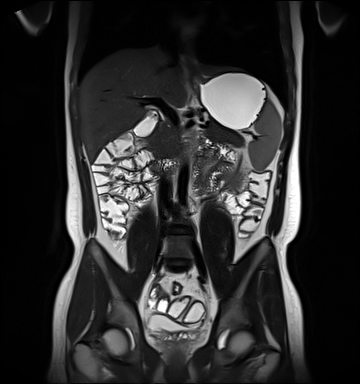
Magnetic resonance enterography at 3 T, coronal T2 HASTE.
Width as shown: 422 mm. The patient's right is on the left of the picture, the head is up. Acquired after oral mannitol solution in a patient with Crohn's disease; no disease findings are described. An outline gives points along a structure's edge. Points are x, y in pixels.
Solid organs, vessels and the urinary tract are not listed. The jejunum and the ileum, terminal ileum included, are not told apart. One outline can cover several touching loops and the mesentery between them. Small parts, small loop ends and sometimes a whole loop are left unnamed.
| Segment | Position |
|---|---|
| stomach | outline (228, 71) (246, 72) (257, 77) (264, 84) (267, 92) (266, 101) (256, 120) (249, 127) (241, 130) (233, 130) (216, 122) (198, 99) (199, 83) |
| duodenum | outline (150, 108) (156, 109) (161, 118) (151, 135) (148, 137) (138, 138) (132, 132) (132, 128); outline (199, 132) (202, 132) (206, 138) (203, 139) (195, 147) (195, 150) (186, 156) (174, 171) (157, 174) (148, 166) (156, 160) (157, 157) (179, 157) (180, 153) (186, 149) (183, 144) (184, 139) (187, 138) (195, 140) (195, 135) |
| small intestine | outline (140, 148) (147, 148) (153, 154) (153, 160) (147, 166) (159, 176) (159, 179) (152, 199) (139, 208) (131, 204) (127, 199) (115, 193) (111, 193) (109, 187) (112, 168) (119, 160) (129, 156); outline (154, 281) (158, 282) (162, 290) (169, 298) (169, 302) (164, 313) (148, 308) (149, 291); outline (207, 138) (227, 143) (241, 155) (239, 164) (233, 173) (223, 179) (224, 183) (222, 187) (224, 190) (233, 194) (243, 190) (249, 192) (250, 203) (242, 212) (240, 219) (232, 218) (232, 215) (226, 209) (224, 203) (219, 199) (217, 192) (202, 196) (193, 195) (194, 192) (191, 184) (194, 182) (192, 169) (195, 158) (192, 156) (192, 153), excluding the area inside outline (203, 164) (207, 167) (207, 170) (206, 171) (205, 175) (202, 178) (202, 174) (203, 173) |
| cecum | outline (121, 232) (126, 232) (123, 238) (124, 254) (121, 253) (118, 246) (116, 248) (114, 247) (114, 241) (109, 235) (109, 234) |
| ascending colon | outline (103, 147) (116, 161) (116, 164) (109, 172) (108, 191) (121, 197) (129, 204) (129, 209) (126, 214) (126, 231) (108, 233) (101, 224) (97, 194) (90, 165) |
| transverse colon | outline (128, 131) (134, 135) (135, 150) (120, 159) (113, 158) (109, 154) (106, 145) |
| descending colon | outline (266, 169) (271, 170) (272, 175) (260, 222) (251, 234) (247, 234) (242, 230) (238, 231) (238, 224) (242, 218) (243, 212) (251, 203) (251, 194) (248, 190) (250, 181) (248, 174) (252, 170) (262, 171) |
| sigmoid colon | outline (184, 295) (189, 295) (193, 299) (197, 299) (204, 304) (206, 312) (202, 320) (201, 319) (196, 323) (184, 325) (180, 321) (185, 313) (184, 311) (178, 319) (172, 319) (166, 315) (165, 313) (169, 303) (175, 298) (179, 298); outline (174, 281) (182, 285) (182, 290) (177, 295) (173, 295) (171, 291) (172, 283) |